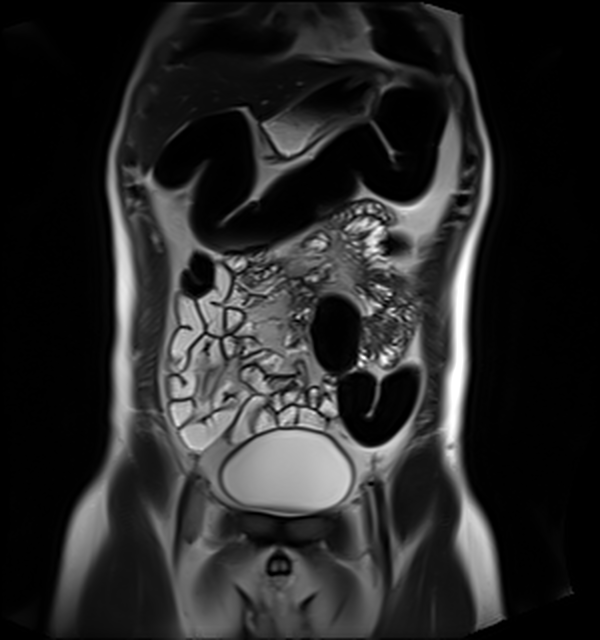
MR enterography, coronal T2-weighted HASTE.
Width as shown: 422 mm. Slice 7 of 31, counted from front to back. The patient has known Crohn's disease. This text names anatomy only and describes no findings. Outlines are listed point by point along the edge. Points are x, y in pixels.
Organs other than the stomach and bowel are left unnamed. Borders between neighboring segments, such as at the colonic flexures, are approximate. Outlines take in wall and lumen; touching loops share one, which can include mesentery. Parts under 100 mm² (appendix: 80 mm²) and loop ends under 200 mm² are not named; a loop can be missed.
Seen on this image: the stomach, the small intestine (jejunum and ileum) on both sides of the midline, the ascending colon to the right of the midline, the transverse colon on both sides of the midline and the sigmoid colon.
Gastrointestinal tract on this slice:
- Stomach: outline 340,74 375,74 381,84 379,99 359,121 328,133 299,157 278,157 258,127 260,120 276,108 299,98 322,80
- Small intestine (jejunum and ileum): outline 322,226 333,230 333,243 327,250 331,267 313,292 305,336 309,353 292,353 284,347 284,336 292,323 287,291 279,299 258,301 245,317 253,322 261,347 283,358 280,374 293,374 296,360 303,358 312,388 319,388 322,378 331,376 337,404 331,425 327,429 310,429 300,423 268,429 252,435 243,443 232,443 226,429 203,453 192,455 174,437 172,410 166,391 168,370 164,352 170,334 174,339 178,321 178,272 188,263 192,250 203,244 220,256 259,254 269,248 253,265 263,266 276,258 285,260 287,275 297,276 318,259 304,257 300,246 308,234, excluding the area inside outline 234,360 241,362 237,364 239,368 237,372 239,381 237,383 247,384 251,386 251,389 249,391 240,389 235,395 232,395 232,384 227,379 220,381 220,376; outline 366,198 381,200 397,210 399,217 381,236 381,247 389,256 387,265 411,284 419,298 419,317 405,347 389,365 379,369 360,369 354,365 362,324 352,295 352,274 342,267 342,252 346,244 338,237 338,226 334,221 338,210
- Ascending colon: outline 204,116 207,116 207,123 203,130 203,167 185,185 173,191 162,189 152,179 152,168 160,152 190,122
- Transverse colon: outline 412,76 439,84 449,100 449,119 437,158 437,177 429,195 421,203 413,209 396,209 356,187 353,199 338,209 333,217 259,253 220,255 196,241 190,231 190,196 206,163 204,130 208,114 247,112 257,138 257,173 251,192 255,196 278,174 311,158 334,134 361,126 388,86 405,86
- Sigmoid colon: outline 328,290 349,296 357,306 361,329 353,358 356,368 369,370 378,386 386,377 384,372 391,372 400,364 417,366 421,370 419,399 413,413 391,441 375,449 360,449 350,441 338,411 332,376 312,355 308,318 314,311 316,298; outline 390,228 403,228 413,234 413,251 409,255 396,255 392,259 384,251 382,236